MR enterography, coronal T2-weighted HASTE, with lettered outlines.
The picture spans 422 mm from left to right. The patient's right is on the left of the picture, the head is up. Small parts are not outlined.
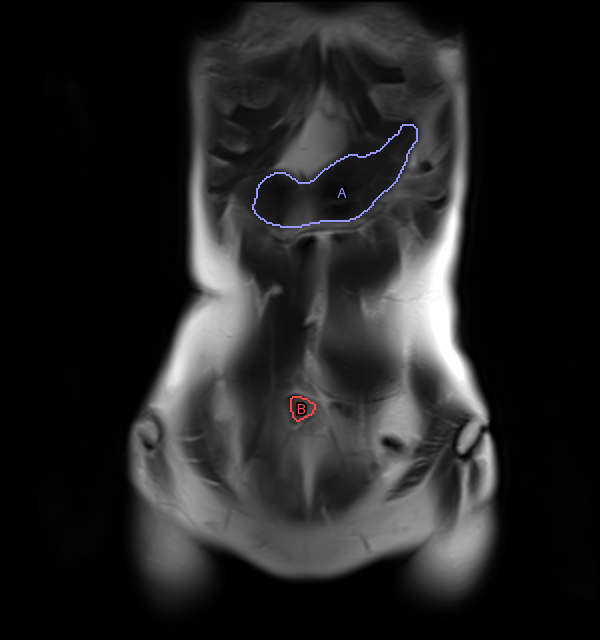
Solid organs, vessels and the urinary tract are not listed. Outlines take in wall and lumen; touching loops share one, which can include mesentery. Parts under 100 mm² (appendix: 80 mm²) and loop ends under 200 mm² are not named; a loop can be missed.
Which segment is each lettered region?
A: stomach
B: small intestine